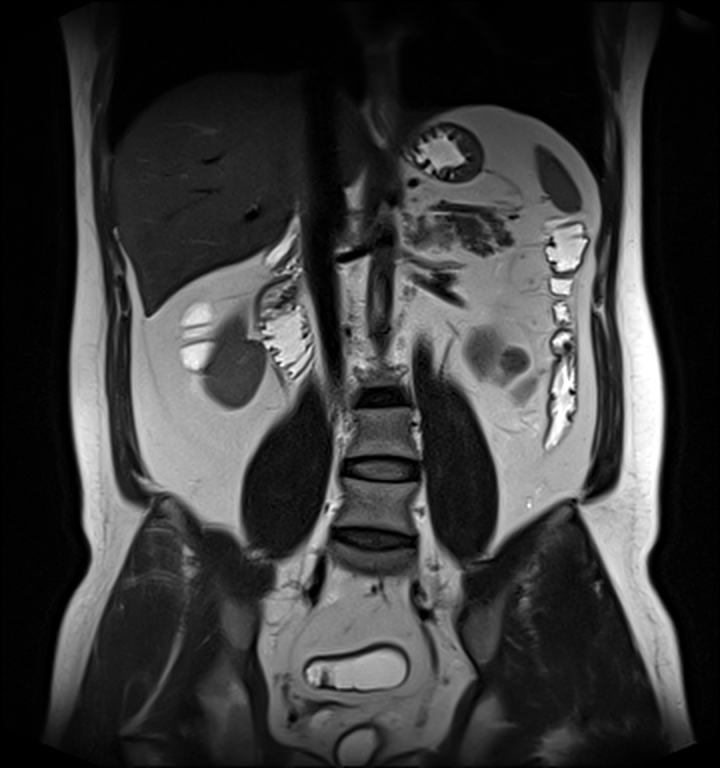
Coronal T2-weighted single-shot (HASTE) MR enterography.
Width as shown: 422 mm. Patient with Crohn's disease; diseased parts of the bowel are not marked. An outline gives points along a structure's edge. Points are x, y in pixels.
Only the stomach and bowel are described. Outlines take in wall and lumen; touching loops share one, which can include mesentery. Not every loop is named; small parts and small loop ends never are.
Seen on this image: the stomach to the left of the midline, the duodenum to the right of the midline, the ascending colon to the right of the midline, the descending colon to the left of the midline, the sigmoid colon and the rectum.
The stomach is seen at outline (438, 122) (459, 124) (479, 140) (483, 165) (473, 179) (461, 183) (440, 181) (402, 157) (400, 148) (408, 136).
The duodenum occupies outline (288, 228) (297, 228) (299, 232) (303, 269) (297, 280) (297, 301) (307, 314) (315, 346) (315, 367) (299, 383) (276, 371) (256, 329) (254, 305) (256, 292) (270, 281) (270, 274) (262, 267) (262, 256).
The ascending colon lies at outline (194, 300) (209, 302) (213, 310) (207, 334) (213, 342) (213, 351) (205, 367) (197, 373) (184, 367) (178, 355) (182, 345) (180, 316).
Descending colon, 2 separate parts: outline (552, 216) (583, 222) (589, 236) (589, 247) (581, 267) (573, 276) (573, 289) (567, 297) (552, 295) (548, 289) (552, 272) (544, 257) (542, 226); outline (556, 300) (563, 300) (569, 306) (575, 326) (577, 411) (567, 435) (553, 451) (546, 453) (542, 449) (546, 388) (554, 359) (548, 340) (558, 327) (550, 308).
Sigmoid colon: outline (378, 642) (397, 644) (409, 656) (409, 675) (393, 689) (369, 693) (312, 689) (302, 679) (302, 666) (312, 656) (353, 652).
Rectum: outline (362, 722) (379, 724) (385, 730) (385, 745) (367, 767) (340, 767) (332, 755) (334, 742) (342, 732).